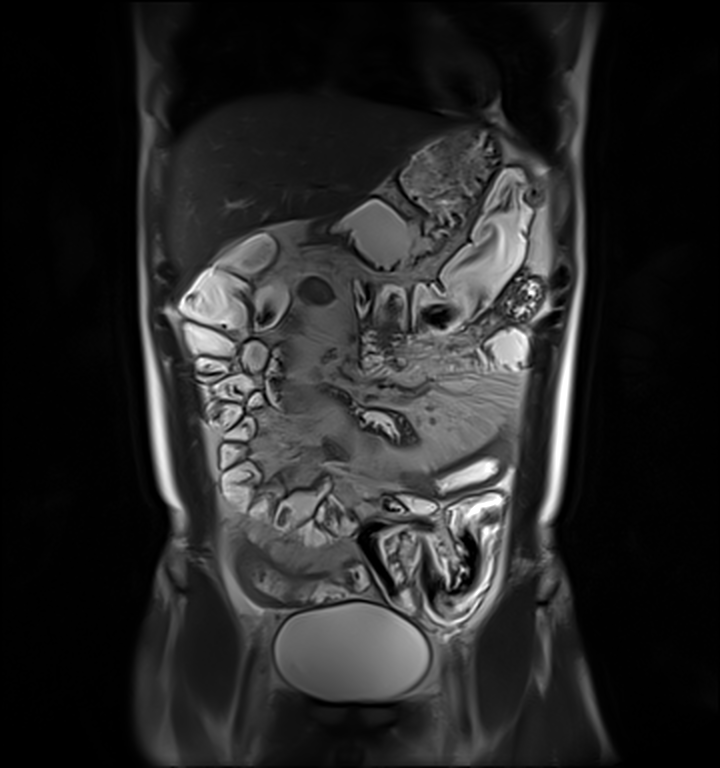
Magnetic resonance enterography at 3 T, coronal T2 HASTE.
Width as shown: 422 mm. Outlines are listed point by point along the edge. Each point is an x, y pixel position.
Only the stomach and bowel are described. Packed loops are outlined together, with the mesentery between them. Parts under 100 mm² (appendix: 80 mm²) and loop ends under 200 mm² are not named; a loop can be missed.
Seen on this image: the stomach, the small intestine on both sides of the midline, the transverse colon on both sides of the midline, the descending colon to the left of the midline and the sigmoid colon.
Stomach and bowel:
- Stomach: outline 476,122 495,128 503,150 503,167 465,225 437,253 411,267 374,271 341,243 316,245 308,239 306,230 312,222 337,216 370,194 379,194 400,210 411,212 410,204 394,183 394,174 406,154 430,134
- Small intestine: outline 182,320 217,328 238,340 261,336 268,342 283,340 287,344 287,409 260,413 261,429 251,442 253,457 266,476 282,468 293,468 295,481 309,484 325,470 333,476 335,495 351,506 362,498 401,490 402,472 429,472 445,466 473,452 500,430 511,438 513,461 495,485 442,501 433,519 368,519 357,528 353,539 308,549 295,537 284,537 267,523 242,515 220,495 216,463 220,432 202,417 192,360 182,343; outline 246,538 263,548 282,570 292,574 337,576 346,560 365,558 373,579 367,591 350,595 337,603 319,607 262,607 246,597 232,573 234,552; outline 308,276 323,278 333,288 335,299 327,305 304,303 298,297 298,286; outline 324,440 339,442 349,452 349,457 345,461 326,459 322,451; outline 348,398 354,404 391,408 405,414 419,434 419,445 402,449 390,445 375,433 360,431 348,411; outline 370,306 369,315 374,322 383,320 392,328 405,330 419,338 401,348 405,360 403,369 383,381 374,381 358,369 356,314 363,318; outline 524,268 537,274 545,286 543,303 533,318 531,363 513,375 484,375 472,359 474,342 460,332 487,312
- Transverse colon: outline 258,230 269,230 281,244 277,263 257,285 281,278 289,286 291,307 283,319 261,335 248,333 241,339 217,327 184,319 176,311 182,292 204,268 221,264 234,244; outline 512,162 529,168 543,190 543,201 535,210 523,267 487,311 461,331 445,335 416,335 396,329 383,319 374,321 371,305 363,317 356,313 352,299 352,282 356,278 364,284 384,280 411,284 433,278 440,264 466,239 498,172
- Descending colon: outline 476,490 503,492 509,509 501,528 491,587 479,609 463,625 452,629 450,600 454,582 444,534 440,532 446,521 446,506 454,498
- Sigmoid colon: outline 368,520 427,520 439,528 453,582 449,600 451,629 438,627 427,617 410,617 394,605 376,570 354,543 358,528